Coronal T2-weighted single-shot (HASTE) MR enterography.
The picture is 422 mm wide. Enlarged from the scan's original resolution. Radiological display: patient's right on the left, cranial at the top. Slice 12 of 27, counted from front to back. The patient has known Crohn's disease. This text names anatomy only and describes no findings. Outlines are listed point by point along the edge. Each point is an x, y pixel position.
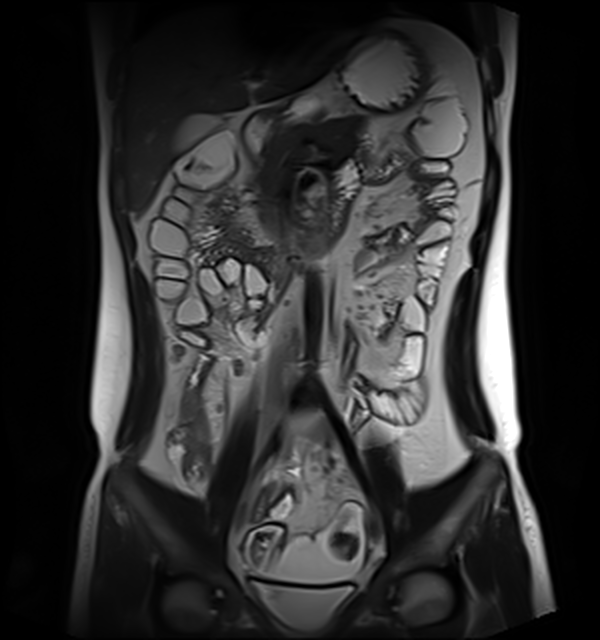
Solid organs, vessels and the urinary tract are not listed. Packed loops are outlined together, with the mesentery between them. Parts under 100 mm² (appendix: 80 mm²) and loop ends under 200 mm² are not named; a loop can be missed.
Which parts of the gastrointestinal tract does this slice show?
The slice passes through the stomach, the duodenum on both sides of the midline, the jejunum/ileum on both sides of the midline, the ascending colon on the patient's right, the transverse colon on the patient's right, the descending colon on the patient's left and the sigmoid colon on both sides of the midline.
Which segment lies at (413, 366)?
Jejunum/ileum.
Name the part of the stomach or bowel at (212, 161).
Transverse colon.
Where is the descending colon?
Outline (346, 322) (349, 322) (359, 340) (359, 349) (355, 363) (347, 374) (345, 383) (342, 383) (342, 348) (346, 341); outline (444, 76) (451, 76) (457, 84) (461, 109) (469, 120) (467, 143) (455, 157) (418, 157) (404, 143) (400, 132) (416, 117) (416, 110) (426, 101) (430, 88).
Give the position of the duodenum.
Outline (258, 108) (265, 108) (266, 112) (275, 114) (275, 127) (267, 136) (267, 145) (261, 150) (261, 155) (252, 157) (250, 150) (240, 139) (240, 128) (242, 122); outline (352, 158) (357, 160) (361, 187) (345, 202) (345, 211) (333, 239) (321, 247) (296, 249) (290, 243) (290, 238) (311, 232) (334, 211) (334, 176) (340, 166).
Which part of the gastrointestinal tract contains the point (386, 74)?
Stomach.